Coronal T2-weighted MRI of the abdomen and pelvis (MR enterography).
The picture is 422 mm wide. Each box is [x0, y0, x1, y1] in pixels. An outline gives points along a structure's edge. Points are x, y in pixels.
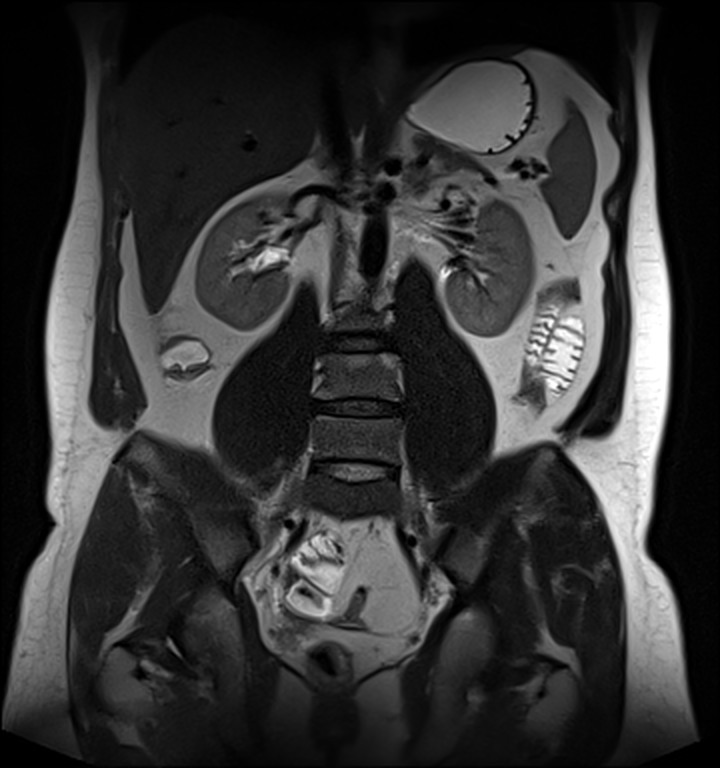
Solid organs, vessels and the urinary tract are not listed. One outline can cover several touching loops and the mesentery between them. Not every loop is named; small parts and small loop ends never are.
This slice shows the stomach to the left of the midline, the small bowel on both sides of the midline, the ascending colon to the right of the midline, the descending colon to the left of the midline, the sigmoid colon and the rectum.
Bowel segments:
- Stomach: box [404, 58, 537, 155]
- Small bowel: box [280, 530, 345, 621]; box [524, 298, 585, 403]
- Ascending colon: box [156, 328, 213, 389]
- Descending colon: box [512, 362, 547, 413]; box [550, 278, 581, 303]
- Sigmoid colon: outline 358,586 369,588 367,601 359,614 363,627 338,627 334,620 344,613 352,592
- Rectum: box [306, 640, 353, 685]